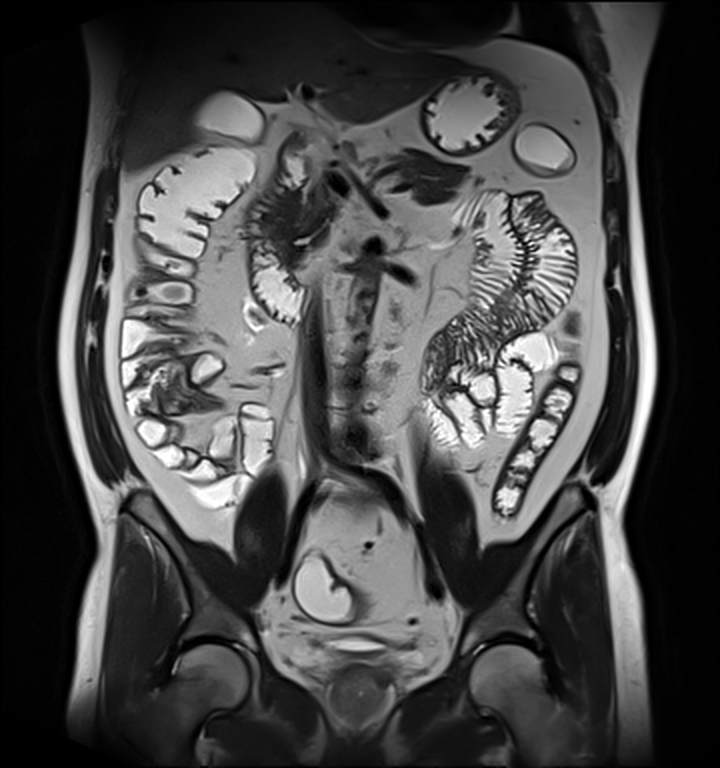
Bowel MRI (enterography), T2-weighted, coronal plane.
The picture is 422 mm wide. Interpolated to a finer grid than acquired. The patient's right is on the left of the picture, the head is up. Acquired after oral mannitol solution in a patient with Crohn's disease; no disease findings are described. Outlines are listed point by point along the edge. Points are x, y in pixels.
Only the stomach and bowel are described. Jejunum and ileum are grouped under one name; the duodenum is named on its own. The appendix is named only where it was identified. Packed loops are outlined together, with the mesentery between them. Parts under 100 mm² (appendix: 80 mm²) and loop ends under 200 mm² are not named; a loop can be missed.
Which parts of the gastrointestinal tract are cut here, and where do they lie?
Seen on this image: the stomach on the left side, the duodenum on the right side, the jejunum/ileum on both sides, the appendix on the right side, the cecum on the right side, the ascending colon on the right side, the descending colon on the left side and the sigmoid colon on both sides.
The stomach lies at outline 472,66 505,74 519,90 521,115 487,147 471,155 442,153 422,135 416,112 420,102 436,88.
Duodenum: outline 298,128 305,130 303,141 311,150 307,170 311,177 277,206 273,233 285,252 285,267 295,272 300,284 309,284 315,291 309,317 301,325 280,325 270,319 248,285 242,218 246,206 272,181 278,169 280,144.
Jejunum/ileum, 4 separate parts: outline 248,400 269,406 277,441 265,473 241,494 233,507 210,509 194,501 190,486 164,469 134,435 134,422 150,416 154,420 165,418 183,426 182,442 198,454 207,454 214,420 239,414 242,402; outline 204,350 221,354 225,369 213,378 209,387 196,387 190,381 192,374 188,366 192,356; outline 246,292 255,294 257,303 267,312 267,329 254,331 242,323 240,298; outline 492,188 512,194 541,190 545,207 575,240 579,271 569,305 541,328 557,344 557,361 533,374 535,391 531,394 527,421 519,433 511,439 495,433 488,435 479,449 465,443 442,445 432,435 428,418 418,403 422,397 418,387 420,358 432,332 468,303 468,276 476,261 476,244 448,214 468,190.
Appendix: outline 168,358 185,362 191,385 223,398 225,409 218,411 205,403 192,401 178,387 166,365.
The cecum is seen at outline 122,358 135,358 146,368 165,362 177,387 192,402 205,404 219,413 188,413 171,419 154,419 151,415 145,419 130,417 124,411 122,390 118,385 118,360.
The ascending colon occupies outline 206,146 247,146 255,152 257,161 253,181 209,222 207,249 197,262 193,278 197,288 195,313 183,324 189,332 185,338 187,347 153,367 146,367 135,357 120,359 118,326 126,305 124,290 128,278 138,271 134,251 138,190 166,162 197,154.
The descending colon lies in 2 separate regions: outline 530,116 539,116 571,140 577,156 573,171 559,177 532,177 514,161 514,132; outline 568,362 575,362 583,371 571,394 571,415 563,431 557,441 546,441 541,435 528,435 524,428 542,395 544,384 550,379 554,366.
The sigmoid colon appears in 2 parts: outline 308,550 323,552 335,573 367,598 363,619 351,627 332,627 302,615 294,603 290,584 294,568; outline 522,432 555,443 535,470 519,513 500,519 492,513 492,488 498,470.